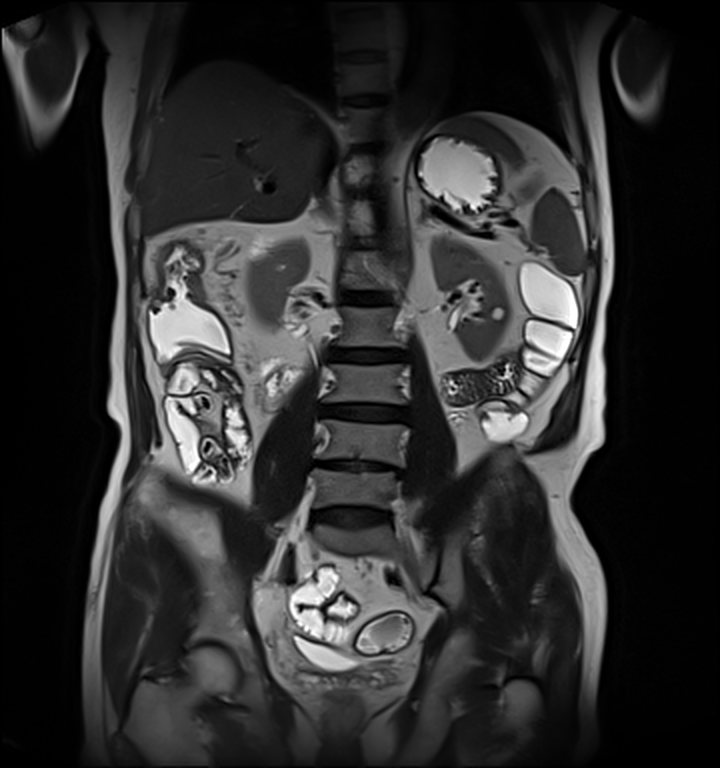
Magnetic resonance enterography at 3 T, coronal T2 HASTE.
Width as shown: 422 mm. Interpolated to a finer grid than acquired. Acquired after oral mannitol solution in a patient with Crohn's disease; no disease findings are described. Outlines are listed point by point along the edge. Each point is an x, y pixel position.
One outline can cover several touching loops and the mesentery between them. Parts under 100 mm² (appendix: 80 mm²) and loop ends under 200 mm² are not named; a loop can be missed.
The stomach is seen at outline 434,134 469,136 497,156 503,187 485,211 462,215 430,199 416,185 414,152.
The small intestine appears in 3 parts: outline 182,362 191,362 201,372 193,389 209,396 209,407 189,418 201,426 202,440 213,436 224,443 222,402 228,395 228,388 218,366 221,364 230,372 235,370 243,384 241,405 247,416 247,425 253,432 253,441 249,444 251,459 243,473 235,468 235,475 227,485 219,481 192,481 194,476 184,471 162,417 160,406 164,403 166,384 176,364; outline 318,564 333,564 339,570 339,587 319,611 341,622 351,632 351,639 345,647 324,645 315,637 304,635 290,621 290,612 286,609 290,592 313,576; outline 502,354 511,354 517,360 517,381 511,391 480,397 471,404 467,419 461,425 452,425 442,401 442,374 448,368 461,370 466,366 485,370.
The cecum occupies outline 182,348 197,348 217,358 217,371 227,388 227,395 204,383 202,372 191,361 176,363 169,377 158,371 156,362 162,354 171,356.
The ascending colon lies at outline 178,238 187,238 203,254 203,301 213,306 227,328 233,342 231,361 212,357 197,347 182,347 171,355 162,353 156,361 148,343 150,298 158,287 154,252 168,240.
Descending colon: outline 524,260 537,260 571,282 579,300 579,327 565,365 525,412 529,416 527,429 509,441 490,443 474,408 482,400 503,398 516,387 520,375 518,348 522,345 522,324 528,315 516,289 516,270.
The sigmoid colon lies in 2 separate regions: outline 336,590 347,590 361,606 359,615 347,623 324,613 326,602; outline 386,610 405,610 417,622 413,641 393,655 358,655 352,647 352,636 364,620.